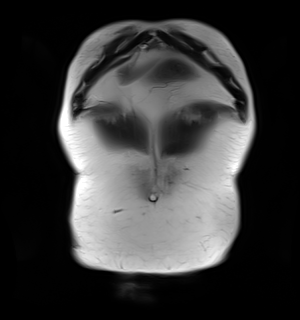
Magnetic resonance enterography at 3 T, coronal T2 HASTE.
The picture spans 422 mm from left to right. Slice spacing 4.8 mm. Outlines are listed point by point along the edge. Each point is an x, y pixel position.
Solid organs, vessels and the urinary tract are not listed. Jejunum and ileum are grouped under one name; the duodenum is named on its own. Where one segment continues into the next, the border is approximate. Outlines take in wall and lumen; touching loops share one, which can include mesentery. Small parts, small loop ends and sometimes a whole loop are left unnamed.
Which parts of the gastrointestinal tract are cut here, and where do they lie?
The stomach occupies outline 168,59 180,60 193,71 193,74 184,79 169,79 166,81 153,80 151,77 153,71.